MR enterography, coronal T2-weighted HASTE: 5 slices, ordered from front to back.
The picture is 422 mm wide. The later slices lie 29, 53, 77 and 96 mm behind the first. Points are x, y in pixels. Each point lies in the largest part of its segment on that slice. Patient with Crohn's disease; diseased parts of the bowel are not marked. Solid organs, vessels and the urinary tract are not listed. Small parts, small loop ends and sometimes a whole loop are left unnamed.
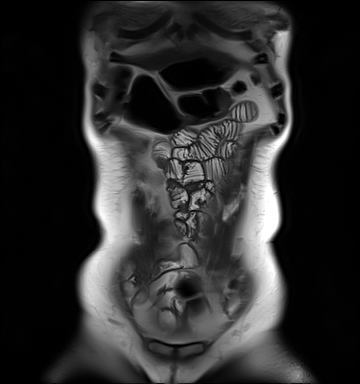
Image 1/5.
Stomach (194, 72), small intestine (197, 165), transverse colon (145, 105), sigmoid colon (189, 286).
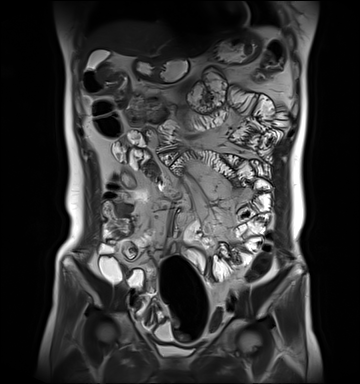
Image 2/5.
Stomach (242, 47), small intestine (266, 200), cecum (115, 226), ascending colon (107, 122), transverse colon (138, 109), sigmoid colon (182, 289).
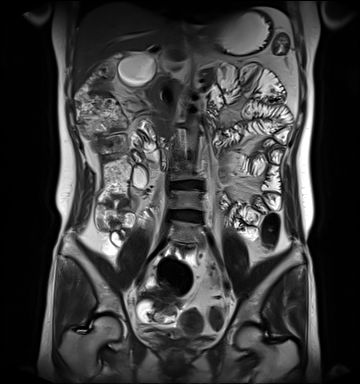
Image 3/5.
Stomach (248, 33), duodenum (136, 70), small intestine (254, 235), cecum (105, 223), ascending colon (98, 112), descending colon (282, 43), sigmoid colon (172, 273).
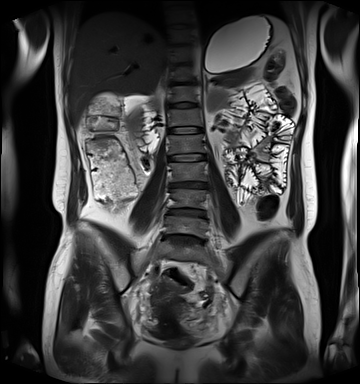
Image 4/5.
Stomach (236, 45), duodenum (149, 139), small intestine (284, 154), ascending colon (114, 179), descending colon (267, 207), sigmoid colon (171, 278), rectum (182, 344).
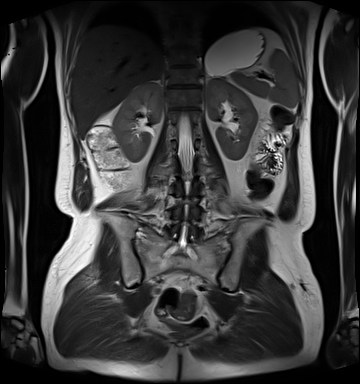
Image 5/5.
Stomach (239, 49), small intestine (270, 145), ascending colon (114, 167), descending colon (262, 187), rectum (183, 308).
Summary: stomach (images 1, 2, 3, 4 and 5); duodenum (images 3 and 4); small intestine (images 1, 2, 3, 4 and 5); cecum (images 2 and 3); ascending colon (images 2, 3, 4 and 5); transverse colon (images 1 and 2); descending colon (images 3, 4 and 5); sigmoid colon (images 1, 2, 3 and 4); rectum (images 4 and 5).